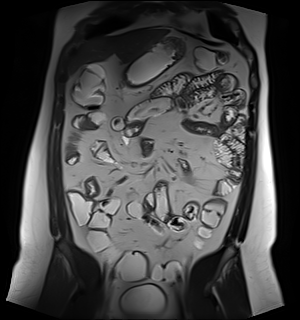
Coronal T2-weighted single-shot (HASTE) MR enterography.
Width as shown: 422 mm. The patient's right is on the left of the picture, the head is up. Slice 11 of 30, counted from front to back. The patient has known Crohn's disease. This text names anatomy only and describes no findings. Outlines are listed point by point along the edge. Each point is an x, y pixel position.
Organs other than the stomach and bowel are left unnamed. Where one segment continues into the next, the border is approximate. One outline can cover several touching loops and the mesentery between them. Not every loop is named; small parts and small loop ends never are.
The stomach is seen at outline 167,36 178,37 185,43 186,51 182,58 146,85 137,88 127,86 122,77 124,69 134,59 147,51 157,41.
Small intestine, 8 separate parts: outline 73,132 77,133 80,137 76,143 77,150 80,155 79,160 75,164 69,165 65,161 65,146 68,141 68,137; outline 94,113 101,114 103,117 104,116 104,120 98,128 94,130 79,130 72,126 71,121 74,116 79,114 87,114 90,116; outline 90,176 95,177 99,186 99,193 93,199 83,194 84,181; outline 96,140 104,140 106,142 108,149 115,160 114,163 106,163 93,156 90,147; outline 218,69 233,74 238,80 239,87 243,89 246,93 245,105 240,110 240,112 244,114 246,118 245,157 242,175 239,183 232,191 221,198 212,194 217,180 227,175 227,169 216,159 213,148 213,141 215,138 206,134 189,132 181,125 181,121 184,118 217,124 223,112 223,103 216,96 206,98 194,104 185,113 181,112 177,108 174,108 156,116 149,117 141,132 136,136 131,137 128,144 124,144 121,139 122,134 119,131 113,130 110,126 110,121 113,117 124,117 126,113 134,105 147,99 150,93 157,86 169,80 176,74 188,72 197,76; outline 159,180 167,182 169,204 173,214 181,215 183,206 189,201 196,201 199,204 196,219 189,220 182,231 174,232 166,227 161,234 158,234 152,230 144,221 132,217 126,211 126,205 129,202 141,202 145,195 152,191 155,184; outline 141,138 150,138 154,141 151,153 145,157 142,155 141,151; outline 178,158 184,159 188,162 191,170 191,175 189,177 184,174 181,166 178,162.
The cecum is seen at outline 69,190 77,190 85,197 95,201 95,205 87,220 86,225 79,226 71,213 66,195.
The transverse colon appears in 2 parts: outline 91,63 99,64 104,69 105,89 104,101 100,108 88,111 72,100 70,90 84,68; outline 196,46 204,46 210,49 227,52 229,54 228,60 224,64 218,65 211,70 200,71 194,64 193,50.
The descending colon is seen at outline 216,198 226,201 226,210 221,217 218,225 212,229 211,235 205,238 198,233 199,228 204,225 200,219 201,211 203,204 206,201.
The sigmoid colon occupies outline 112,197 121,198 122,203 121,208 115,214 107,229 108,234 111,236 111,242 121,252 126,250 136,250 146,255 150,269 157,263 163,264 169,260 179,261 182,265 182,268 176,272 174,281 156,281 151,278 137,282 123,281 115,271 113,266 114,264 103,257 101,254 96,253 91,249 87,240 88,220 91,214 99,207 104,200.